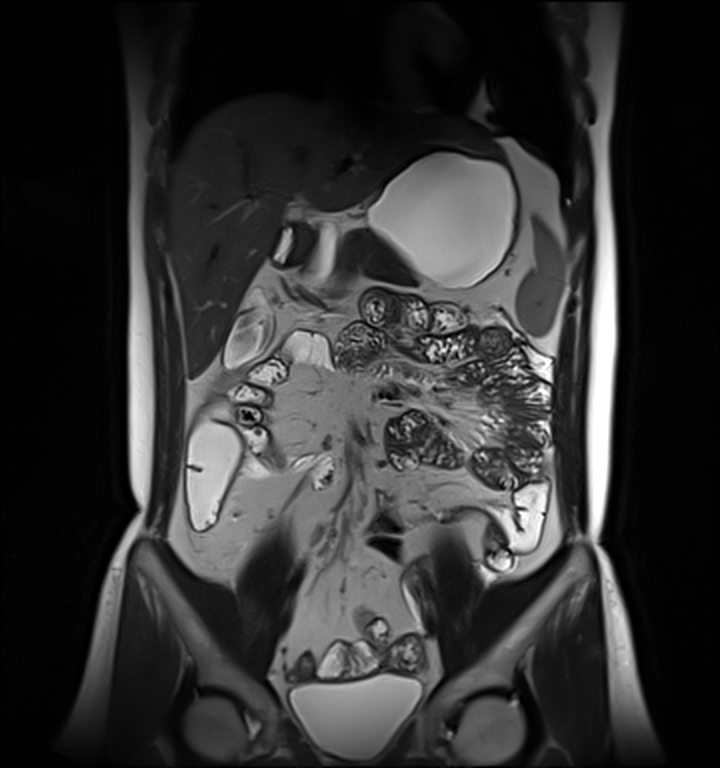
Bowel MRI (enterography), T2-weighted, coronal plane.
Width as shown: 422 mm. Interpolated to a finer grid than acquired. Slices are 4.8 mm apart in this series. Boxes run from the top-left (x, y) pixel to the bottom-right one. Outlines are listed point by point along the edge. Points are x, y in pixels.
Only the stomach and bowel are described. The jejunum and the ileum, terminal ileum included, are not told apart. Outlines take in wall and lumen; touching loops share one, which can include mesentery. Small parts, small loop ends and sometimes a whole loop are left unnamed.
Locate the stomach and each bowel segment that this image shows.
The stomach lies in 2 separate regions: outline 322,222 329,222 337,230 337,253 331,275 323,283 314,285 302,279 298,270 316,239 316,232 310,226 315,228; box (364, 148) to (521, 289).
The duodenum occupies box (270, 222) to (315, 269).
The small intestine (jejunum and ileum) lies in 5 separate regions: outline 272,352 276,362 291,366 291,369 285,383 273,386 275,399 265,410 265,425 271,430 275,445 290,458 325,452 335,460 333,481 325,489 314,489 303,473 289,467 263,477 252,477 244,471 250,454 242,432 234,423 228,388 243,382 250,375 250,366; outline 424,552 429,554 429,563 417,570 415,605 421,610 429,633 421,640 427,652 427,667 419,675 378,671 357,681 322,681 312,677 295,685 284,679 286,670 298,656 304,652 315,656 330,638 343,636 350,642 359,640 362,634 354,621 358,608 383,616 391,628 390,640 402,632 417,632 408,606 400,597 398,582 406,564; outline 370,288 415,294 426,302 455,302 469,308 476,324 503,324 513,334 531,371 542,382 553,384 553,433 543,452 541,473 511,491 492,491 467,467 440,469 420,465 396,471 388,463 384,426 390,418 410,408 439,418 443,420 443,433 469,454 476,445 472,432 484,406 478,399 477,387 456,385 448,379 445,365 428,363 422,346 414,339 424,335 421,329 388,327 385,333 389,341 371,365 361,371 330,369 330,338 333,340 346,324 362,319 358,302; box (366, 538) to (403, 563); outline 490,520 501,528 505,547 517,556 517,567 509,573 498,573 495,579 484,583 480,572 472,571 470,566 488,563 484,536.
The ascending colon lies at outline 254,288 267,298 275,316 275,335 265,353 251,362 249,375 225,390 233,408 233,423 245,442 245,453 217,525 211,531 196,533 186,521 182,495 186,430 222,371 220,350 236,314.
The transverse colon is seen at box (280, 328) to (331, 373).
The descending colon lies in 2 separate regions: outline 498,304 501,304 515,320 515,325 525,332 534,348 555,358 553,383 542,381 542,378 532,371 522,346 518,345 514,334 503,323 484,321 484,316; outline 544,466 551,470 551,497 543,535 540,535 518,521 512,490 541,474.
The sigmoid colon occupies outline 376,488 391,492 397,498 389,505 399,510 402,520 427,514 428,504 440,510 479,504 482,500 509,506 526,530 541,536 539,547 518,557 506,547 502,528 481,511 460,513 439,523 422,521 407,533 368,533 366,526 378,511 374,495.